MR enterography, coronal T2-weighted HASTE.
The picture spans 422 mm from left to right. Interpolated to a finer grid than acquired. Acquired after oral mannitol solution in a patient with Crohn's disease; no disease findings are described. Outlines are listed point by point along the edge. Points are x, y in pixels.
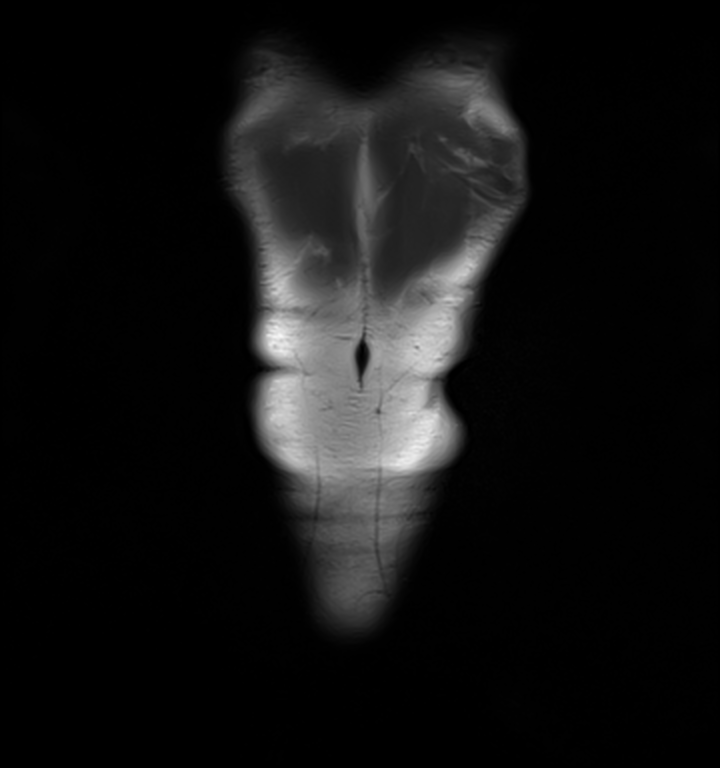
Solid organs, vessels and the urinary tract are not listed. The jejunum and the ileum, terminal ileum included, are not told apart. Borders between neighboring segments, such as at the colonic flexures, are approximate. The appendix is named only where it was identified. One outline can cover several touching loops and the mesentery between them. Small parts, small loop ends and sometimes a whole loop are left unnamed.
None of the segments from stomach to rectum is seen here.